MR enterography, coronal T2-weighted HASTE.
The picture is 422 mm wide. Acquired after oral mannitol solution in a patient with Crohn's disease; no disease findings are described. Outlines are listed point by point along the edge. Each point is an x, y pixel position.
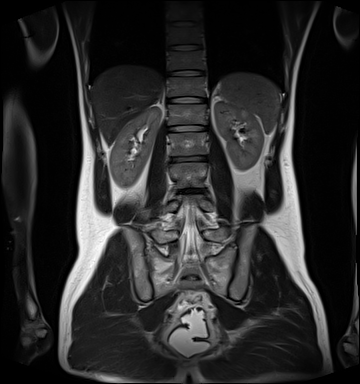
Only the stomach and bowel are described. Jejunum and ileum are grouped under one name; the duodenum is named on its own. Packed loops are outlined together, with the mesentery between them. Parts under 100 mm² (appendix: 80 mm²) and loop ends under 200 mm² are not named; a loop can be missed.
The slice passes through the small intestine (jejunum and ileum) and the rectum.
The small intestine (jejunum and ileum) lies at outline 182,299 191,301 196,307 183,312 178,310 177,304.
Rectum: outline 197,307 201,307 205,311 209,329 209,337 207,339 210,342 210,347 188,358 182,356 168,345 167,337 170,331 180,323 180,315.